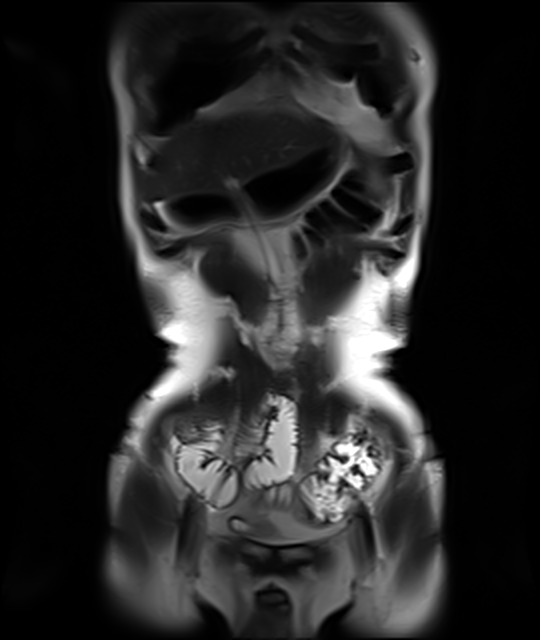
Magnetic resonance enterography at 3 T, coronal T2 HASTE.
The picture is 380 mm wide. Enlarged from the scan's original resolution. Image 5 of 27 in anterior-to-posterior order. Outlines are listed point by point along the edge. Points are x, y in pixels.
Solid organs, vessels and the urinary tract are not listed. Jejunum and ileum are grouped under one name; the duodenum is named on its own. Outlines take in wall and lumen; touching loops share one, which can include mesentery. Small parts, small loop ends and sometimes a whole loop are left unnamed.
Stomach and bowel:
- Stomach: outline (210, 192) (233, 196) (241, 210) (239, 217) (208, 221) (201, 225) (184, 225) (170, 215) (170, 202) (182, 196); outline (328, 146) (339, 152) (335, 175) (321, 191) (289, 213) (277, 217) (260, 215) (244, 195) (242, 186) (252, 178) (291, 166) (306, 154)
- Small intestine: outline (266, 392) (283, 392) (297, 402) (301, 435) (297, 473) (291, 480) (293, 497) (285, 505) (272, 505) (264, 499) (261, 491) (244, 489) (231, 505) (212, 509) (178, 477) (174, 456) (168, 449) (168, 438) (176, 422) (182, 418) (194, 422) (217, 420) (225, 426) (225, 439) (217, 455) (229, 460) (232, 440) (242, 418) (260, 407)
- Transverse colon: outline (348, 170) (359, 170) (369, 187) (383, 196) (381, 223) (365, 235) (344, 237) (321, 249) (308, 249) (305, 257) (296, 257) (292, 249) (292, 234) (302, 231) (304, 212) (327, 198) (334, 184)
- Sigmoid colon: outline (350, 430) (358, 434) (371, 430) (385, 442) (381, 471) (363, 491) (355, 494) (351, 509) (341, 521) (314, 527) (302, 519) (304, 504) (298, 480)